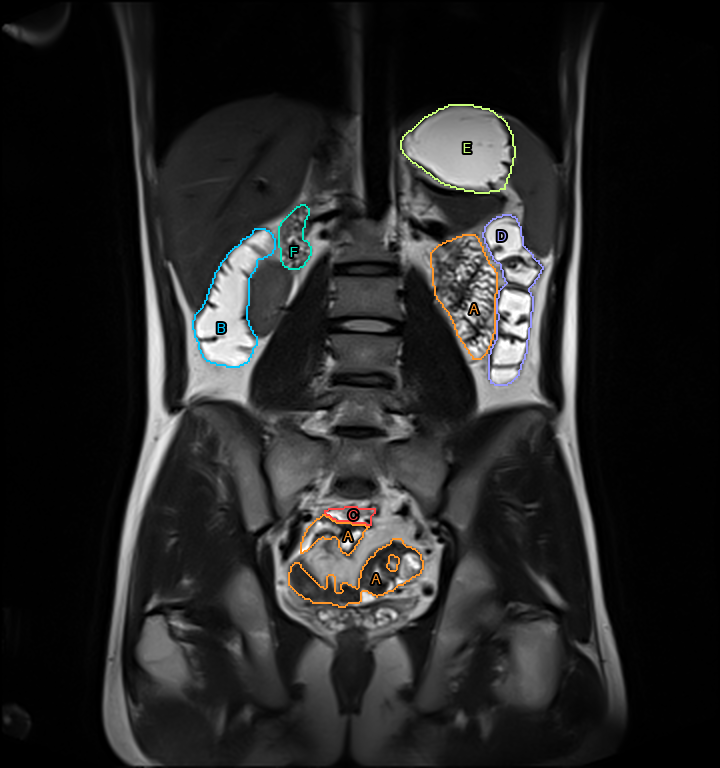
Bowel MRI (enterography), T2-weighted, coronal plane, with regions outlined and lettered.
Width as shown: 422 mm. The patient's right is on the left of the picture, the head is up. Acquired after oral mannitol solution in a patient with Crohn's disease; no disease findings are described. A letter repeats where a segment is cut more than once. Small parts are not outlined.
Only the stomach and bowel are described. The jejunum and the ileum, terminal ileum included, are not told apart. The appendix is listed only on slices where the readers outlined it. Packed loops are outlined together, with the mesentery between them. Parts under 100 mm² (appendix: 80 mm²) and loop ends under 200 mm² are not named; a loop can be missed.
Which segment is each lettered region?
A: small intestine
B: ascending colon
C: sigmoid colon
D: descending colon
E: stomach
F: duodenum